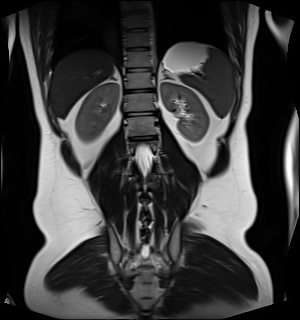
MR enterography, coronal T2-weighted HASTE.
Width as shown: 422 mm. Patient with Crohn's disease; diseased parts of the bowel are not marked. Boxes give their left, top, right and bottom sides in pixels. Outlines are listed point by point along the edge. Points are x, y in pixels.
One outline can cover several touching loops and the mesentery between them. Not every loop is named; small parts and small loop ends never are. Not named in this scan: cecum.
This slice shows the stomach to the left of the midline.
Bowel segments:
- Stomach: box left=162, top=42, right=208, bottom=74